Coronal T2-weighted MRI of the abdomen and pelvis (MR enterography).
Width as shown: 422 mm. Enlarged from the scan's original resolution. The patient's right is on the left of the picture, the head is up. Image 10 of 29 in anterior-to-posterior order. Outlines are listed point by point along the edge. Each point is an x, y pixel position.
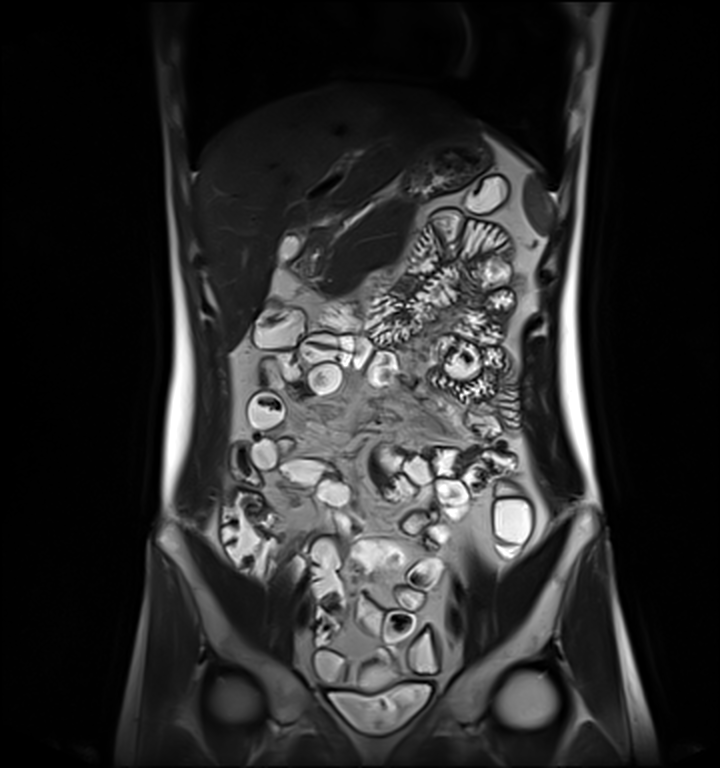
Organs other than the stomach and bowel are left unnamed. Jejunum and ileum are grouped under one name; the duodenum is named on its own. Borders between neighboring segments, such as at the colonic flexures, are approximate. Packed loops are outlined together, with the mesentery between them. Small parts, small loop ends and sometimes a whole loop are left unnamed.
The stomach lies at outline (464, 136) (483, 138) (495, 158) (493, 165) (471, 185) (429, 201) (414, 201) (396, 191) (410, 166) (436, 148).
The duodenum lies at outline (310, 236) (325, 246) (323, 269) (315, 277) (300, 277) (288, 269) (286, 262) (300, 251).
The small intestine lies in 2 separate regions: outline (440, 206) (455, 206) (472, 218) (497, 222) (513, 238) (517, 307) (509, 318) (503, 347) (513, 360) (521, 392) (521, 431) (513, 444) (517, 467) (492, 479) (471, 500) (465, 517) (451, 524) (451, 535) (437, 552) (445, 566) (443, 575) (427, 592) (427, 599) (417, 612) (417, 629) (399, 650) (401, 677) (377, 693) (330, 687) (312, 669) (312, 614) (316, 600) (308, 580) (292, 581) (284, 562) (304, 538) (333, 532) (334, 522) (325, 507) (314, 503) (311, 491) (294, 487) (275, 469) (260, 473) (254, 467) (250, 459) (252, 430) (244, 406) (258, 387) (256, 366) (260, 358) (297, 348) (306, 334) (320, 329) (318, 320) (326, 308) (346, 302) (363, 304) (378, 286) (391, 288) (404, 277) (416, 234), not counting the area inside outline (444, 312) (451, 312) (453, 319) (433, 342) (439, 361) (427, 370) (427, 383) (459, 402) (463, 408) (461, 421) (477, 443) (467, 447) (430, 443) (413, 451) (380, 443) (371, 450) (367, 473) (379, 497) (388, 504) (423, 502) (402, 515) (397, 527) (406, 536) (419, 536) (427, 555) (414, 561) (403, 579) (393, 586) (391, 607) (378, 603) (363, 589) (355, 596) (355, 621) (366, 634) (377, 636) (381, 645) (371, 657) (352, 665) (341, 651) (330, 647) (330, 640) (342, 629) (348, 609) (346, 586) (340, 575) (344, 542) (345, 553) (364, 576) (371, 576) (380, 568) (403, 566) (406, 552) (389, 537) (360, 535) (362, 524) (348, 511) (354, 490) (335, 463) (315, 455) (292, 455) (298, 440) (284, 431) (288, 417) (286, 400) (303, 402) (331, 396) (342, 387) (348, 372) (359, 372) (374, 388) (389, 386) (400, 375) (398, 350) (439, 322); outline (264, 498) (277, 514) (273, 533) (264, 529) (248, 509) (248, 504) (259, 504).
Cecum: outline (218, 504) (247, 504) (253, 519) (277, 538) (279, 543) (269, 554) (261, 577) (242, 573) (222, 551) (216, 537).
The ascending colon appears in 2 parts: outline (236, 440) (245, 440) (247, 459) (261, 474) (259, 491) (263, 501) (259, 503) (220, 503) (220, 498) (228, 490) (242, 483) (232, 475) (228, 465) (230, 446); outline (270, 298) (305, 310) (307, 333) (297, 347) (287, 351) (264, 351) (252, 345) (252, 320).
The transverse colon lies at outline (494, 172) (509, 180) (511, 191) (507, 203) (487, 215) (466, 211) (462, 205) (466, 190).
Sigmoid colon, 2 separate parts: outline (426, 622) (433, 624) (441, 644) (441, 671) (431, 677) (414, 675) (406, 667) (406, 648); outline (494, 484) (498, 494) (525, 494) (535, 506) (533, 535) (511, 561) (502, 561) (494, 551) (490, 525).